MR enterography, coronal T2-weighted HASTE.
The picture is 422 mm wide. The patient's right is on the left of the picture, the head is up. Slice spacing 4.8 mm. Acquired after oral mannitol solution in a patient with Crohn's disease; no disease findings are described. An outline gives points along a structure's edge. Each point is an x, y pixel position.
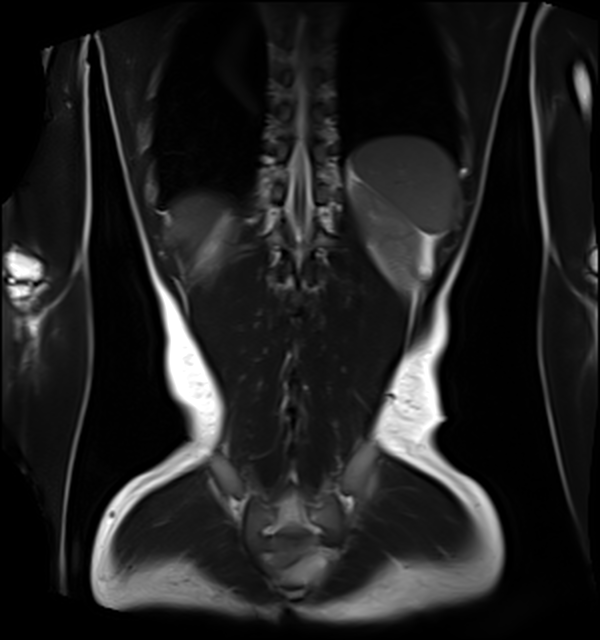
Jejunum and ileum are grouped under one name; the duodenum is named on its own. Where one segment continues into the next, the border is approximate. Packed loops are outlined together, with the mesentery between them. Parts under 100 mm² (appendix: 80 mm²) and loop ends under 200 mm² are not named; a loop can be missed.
This slice shows the rectum.
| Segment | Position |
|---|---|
| rectum | outline 308,552 323,554 329,562 321,581 305,589 293,591 280,587 276,579 278,572 298,556 |